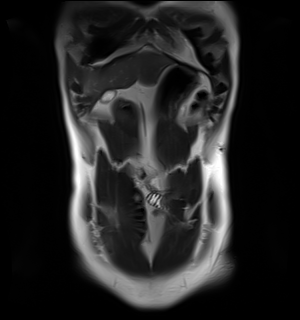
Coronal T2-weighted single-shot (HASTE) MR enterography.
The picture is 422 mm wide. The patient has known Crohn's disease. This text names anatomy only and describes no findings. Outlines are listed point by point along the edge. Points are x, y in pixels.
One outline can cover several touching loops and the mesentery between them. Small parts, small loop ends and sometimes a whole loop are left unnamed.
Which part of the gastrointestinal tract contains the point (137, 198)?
Jejunum/ileum.
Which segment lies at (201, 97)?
Transverse colon.
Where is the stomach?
Outline 118,98 128,100 137,106 138,119 136,123 124,124 115,118 112,112 112,104; outline 174,66 180,66 195,73 199,78 199,84 179,106 174,116 170,114 158,115 154,108 157,87 164,73.
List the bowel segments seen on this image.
The slice passes through the stomach on both sides, the jejunum/ileum on both sides and the transverse colon on the left side.